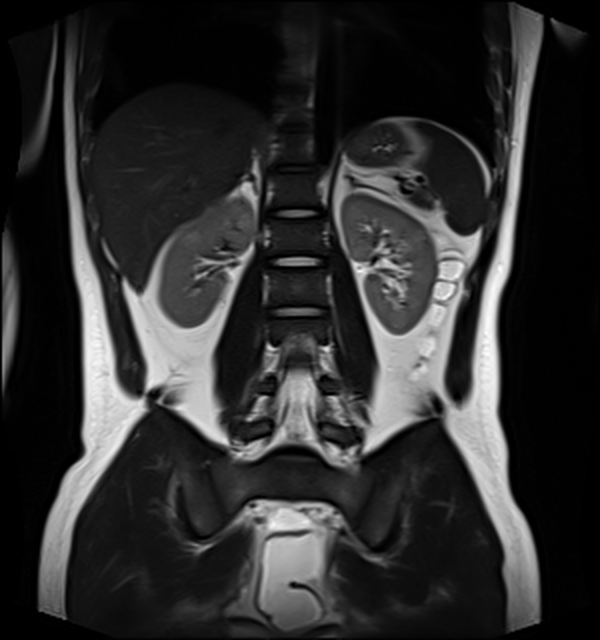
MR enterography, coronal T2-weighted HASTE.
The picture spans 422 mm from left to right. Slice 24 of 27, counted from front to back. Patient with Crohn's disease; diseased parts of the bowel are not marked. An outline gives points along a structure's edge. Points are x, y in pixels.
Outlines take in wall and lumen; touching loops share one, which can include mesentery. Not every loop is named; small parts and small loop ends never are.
The stomach occupies outline 378,124 393,124 403,134 409,153 395,165 385,167 368,167 354,163 348,155 350,146 360,134 365,134.
Descending colon: outline 438,236 447,238 452,246 463,252 465,273 459,280 455,295 447,302 447,313 441,325 433,330 437,345 427,371 417,381 412,381 410,370 416,361 416,346 422,336 432,331 430,288 436,279.
The sigmoid colon lies at outline 278,508 293,508 307,514 315,533 300,531 268,535 268,518.
The rectum is seen at outline 300,532 317,534 325,546 323,573 311,584 323,602 323,617 303,631 280,633 254,607 260,550 268,536.